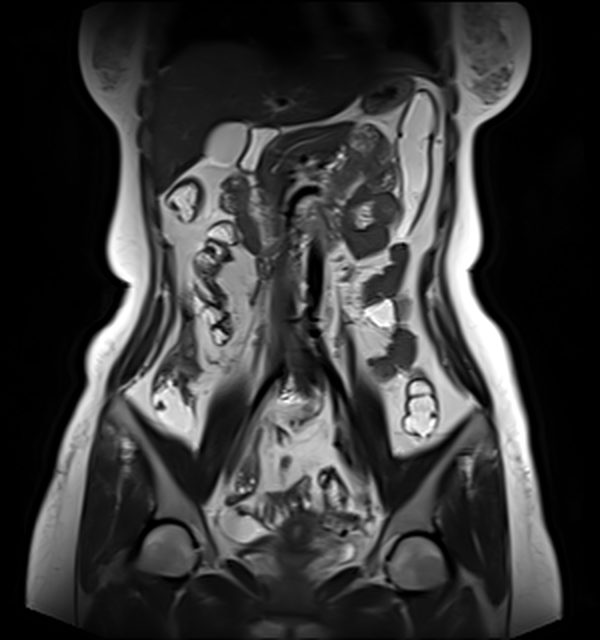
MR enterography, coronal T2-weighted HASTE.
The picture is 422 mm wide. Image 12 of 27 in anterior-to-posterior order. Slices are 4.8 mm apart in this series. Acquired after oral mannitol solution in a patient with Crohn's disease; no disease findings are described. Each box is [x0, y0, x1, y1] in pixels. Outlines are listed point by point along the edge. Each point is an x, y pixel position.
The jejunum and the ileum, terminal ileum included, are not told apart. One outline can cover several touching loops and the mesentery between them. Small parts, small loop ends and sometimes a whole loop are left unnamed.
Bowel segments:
- Stomach: box [360, 70, 415, 115]
- Duodenum: outline 250,126 277,128 279,135 263,150 259,169 248,175 238,171 236,160 244,153; outline 326,200 343,202 341,217 326,215 321,220 315,237 289,261 280,265 275,275 260,275 256,271 256,258 270,244 285,238 298,227 308,213 310,202 321,204
- Small intestine (jejunum and ileum): box [180, 362, 201, 381]; outline 230,174 247,176 249,195 245,201 255,218 263,247 257,255 250,255 243,243 227,248 233,259 215,279 229,300 225,311 231,314 229,325 233,331 227,343 216,345 210,335 210,326 202,323 190,309 190,292 198,279 192,258 196,244 206,237 206,230 212,222 234,221 233,213 224,213 218,207 218,198 224,191 220,184; outline 260,428 261,483 253,495 241,503 247,506 250,514 257,514 256,500 260,496 268,492 287,490 302,474 309,476 311,480 311,499 307,509 290,511 285,523 277,531 260,535 255,543 234,543 231,537 218,529 218,516 230,505 226,503 226,498 234,489 238,474 242,473 242,460 252,451; outline 284,390 295,392 300,398 315,398 321,404 321,409 303,427 295,431 288,429 287,435 282,437 278,433 278,428 283,426 287,430 288,422 300,410 309,412 312,407 311,405 296,405 295,403 284,405 280,397; outline 366,122 385,132 389,146 385,161 395,164 395,183 389,193 397,200 401,219 391,226 389,245 405,242 411,248 407,275 397,293 405,292 411,298 409,315 403,321 415,334 419,351 415,361 391,381 374,379 366,362 374,356 388,355 386,348 394,341 394,332 370,323 364,315 366,308 358,301 360,282 372,272 379,274 390,263 388,250 371,259 356,261 350,255 346,240 340,237 342,208 368,178 360,171 351,180 351,191 347,195 328,195 330,176 336,173 333,167 326,169 328,162 340,151 340,144 349,144 354,130, minus the area inside outline 370,200 373,200 375,204 371,208 371,215 375,221 363,227 356,227 354,208 362,202
- Cecum: outline 164,358 168,364 181,370 177,379 187,386 191,394 187,407 195,410 195,419 187,429 164,425 156,417 150,403 154,372
- Ascending colon: outline 182,296 189,300 189,309 193,314 197,355 195,359 186,361 180,369 168,363 166,354 176,345 182,333
- Transverse colon: box [164, 178, 203, 223]; box [394, 86, 439, 235]
- Sigmoid colon: box [316, 466, 347, 515]; box [402, 378, 439, 443]